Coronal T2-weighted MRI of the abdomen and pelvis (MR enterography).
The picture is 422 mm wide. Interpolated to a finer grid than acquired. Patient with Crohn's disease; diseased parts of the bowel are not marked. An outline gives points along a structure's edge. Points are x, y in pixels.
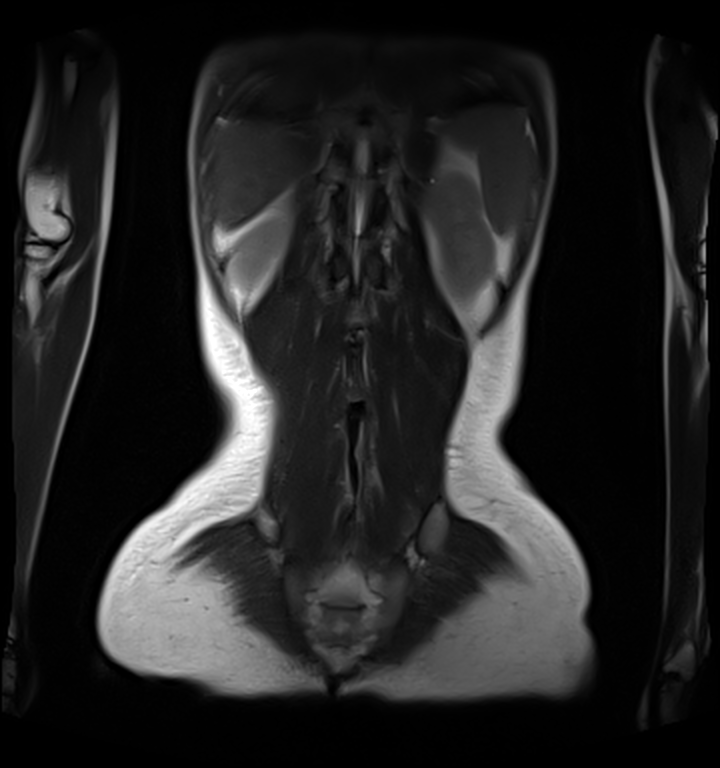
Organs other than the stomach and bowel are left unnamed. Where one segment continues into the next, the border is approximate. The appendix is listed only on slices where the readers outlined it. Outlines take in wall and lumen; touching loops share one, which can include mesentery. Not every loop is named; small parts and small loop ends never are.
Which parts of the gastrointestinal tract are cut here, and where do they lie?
No stomach, small bowel, colon or rectum is identified on this slice.